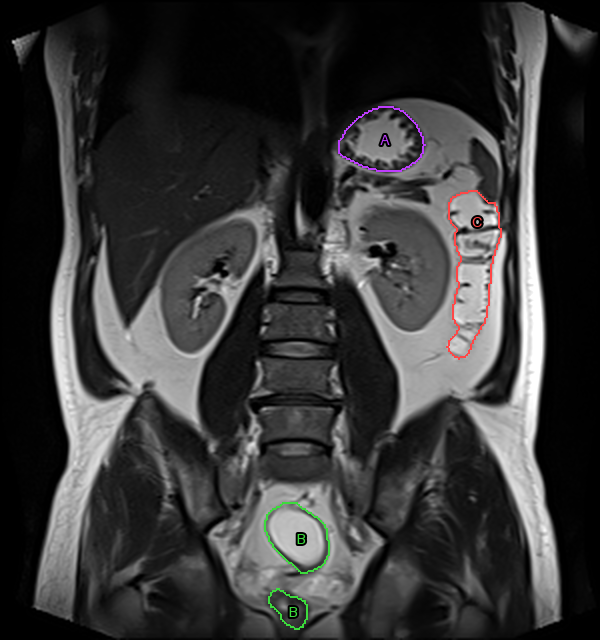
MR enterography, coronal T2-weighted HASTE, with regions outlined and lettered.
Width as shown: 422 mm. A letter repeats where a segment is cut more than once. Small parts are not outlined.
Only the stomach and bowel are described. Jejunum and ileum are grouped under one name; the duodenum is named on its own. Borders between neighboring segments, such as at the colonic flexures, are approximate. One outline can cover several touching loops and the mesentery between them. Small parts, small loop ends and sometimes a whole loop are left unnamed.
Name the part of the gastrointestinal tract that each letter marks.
A: stomach
B: rectum
C: descending colon